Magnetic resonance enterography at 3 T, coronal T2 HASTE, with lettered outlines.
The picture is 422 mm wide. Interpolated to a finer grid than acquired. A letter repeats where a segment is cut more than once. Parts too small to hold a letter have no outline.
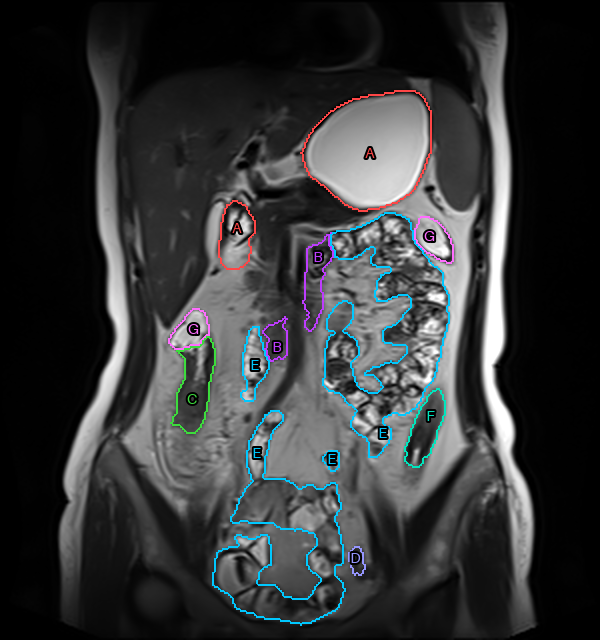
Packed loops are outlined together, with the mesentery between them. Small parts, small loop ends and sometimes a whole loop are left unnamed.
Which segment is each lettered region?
A: stomach
B: duodenum
C: ascending colon
D: sigmoid colon
E: jejunum/ileum
F: descending colon
G: transverse colon